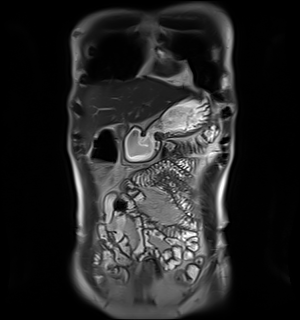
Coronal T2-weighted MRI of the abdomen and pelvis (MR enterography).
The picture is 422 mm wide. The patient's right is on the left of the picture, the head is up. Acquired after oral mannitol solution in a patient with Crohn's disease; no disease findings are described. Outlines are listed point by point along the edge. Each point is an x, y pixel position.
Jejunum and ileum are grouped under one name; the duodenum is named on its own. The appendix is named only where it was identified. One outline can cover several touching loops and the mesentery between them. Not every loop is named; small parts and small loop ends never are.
The stomach lies at outline (201, 93) (207, 96) (211, 111) (209, 120) (205, 124) (203, 124) (195, 132) (185, 136) (167, 138) (160, 137) (161, 141) (160, 149) (149, 161) (128, 162) (125, 160) (122, 140) (118, 139) (115, 136) (115, 128) (117, 125) (124, 124) (129, 127) (137, 125) (142, 129) (145, 129) (153, 120) (157, 118) (168, 106) (174, 102).
The jejunum/ileum lies at outline (173, 155) (197, 158) (199, 160) (196, 167) (191, 172) (194, 176) (194, 183) (191, 187) (195, 192) (195, 197) (192, 198) (191, 200) (195, 205) (197, 212) (196, 219) (198, 221) (197, 235) (199, 239) (199, 248) (195, 252) (192, 259) (183, 260) (178, 266) (171, 270) (164, 270) (155, 261) (135, 261) (136, 265) (133, 269) (128, 270) (129, 278) (125, 283) (118, 282) (103, 268) (103, 265) (101, 264) (99, 268) (102, 271) (105, 278) (102, 284) (97, 282) (93, 277) (92, 261) (94, 252) (98, 246) (99, 237) (97, 225) (102, 221) (101, 217) (103, 214) (104, 196) (112, 190) (118, 191) (119, 183) (133, 171) (146, 168) (160, 160) (162, 157) (169, 157), excluding the area inside outline (140, 187) (156, 187) (162, 191) (166, 196) (167, 201) (182, 212) (177, 218) (176, 222) (166, 225) (159, 224) (149, 215) (140, 211) (138, 205) (146, 198) (146, 195) (140, 189), outline (128, 218) (132, 221) (138, 237) (138, 240) (135, 243) (131, 243) (129, 237) (122, 230), outline (113, 219) (114, 219) (117, 224) (116, 227) (113, 230) (109, 230) (107, 228) (107, 224) (109, 224) and outline (151, 237) (155, 238) (160, 241) (163, 241) (170, 246) (165, 248) (162, 251) (160, 251) (160, 250) (150, 241).
The transverse colon appears in 2 parts: outline (103, 127) (108, 127) (114, 132) (114, 136) (117, 142) (117, 159) (114, 163) (102, 164) (113, 165) (113, 167) (104, 182) (100, 183) (98, 175) (95, 172) (95, 164) (97, 163) (90, 158) (90, 153) (93, 147) (93, 140) (97, 132); outline (212, 122) (217, 123) (219, 131) (212, 142) (210, 142) (206, 147) (202, 147) (202, 150) (205, 153) (192, 153) (185, 156) (173, 154) (169, 156) (159, 157) (159, 153) (162, 150) (161, 145) (162, 147) (166, 140) (183, 140) (188, 138) (193, 138).
Sigmoid colon: outline (199, 255) (204, 257) (204, 262) (197, 279) (190, 285) (185, 285) (177, 282) (174, 277) (176, 272) (183, 270) (189, 263) (191, 263).